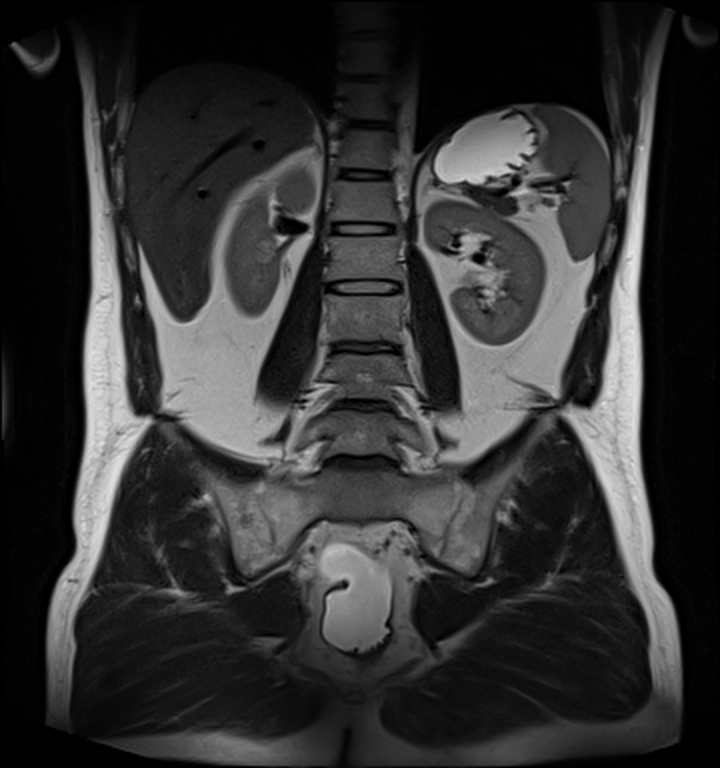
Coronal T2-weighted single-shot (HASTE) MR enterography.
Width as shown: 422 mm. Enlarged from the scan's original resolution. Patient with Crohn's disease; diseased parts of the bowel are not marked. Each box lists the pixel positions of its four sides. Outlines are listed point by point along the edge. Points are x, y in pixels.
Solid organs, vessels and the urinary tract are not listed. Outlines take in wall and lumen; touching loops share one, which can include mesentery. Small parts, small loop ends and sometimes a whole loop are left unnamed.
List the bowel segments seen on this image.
Seen on this image: the stomach to the left of the midline, the sigmoid colon and the rectum.
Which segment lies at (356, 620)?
Rectum.
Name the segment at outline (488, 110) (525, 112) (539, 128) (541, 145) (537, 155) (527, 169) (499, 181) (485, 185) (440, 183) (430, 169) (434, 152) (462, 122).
Stomach.
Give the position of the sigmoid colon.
Box left=316, top=540, right=379, bottom=585.